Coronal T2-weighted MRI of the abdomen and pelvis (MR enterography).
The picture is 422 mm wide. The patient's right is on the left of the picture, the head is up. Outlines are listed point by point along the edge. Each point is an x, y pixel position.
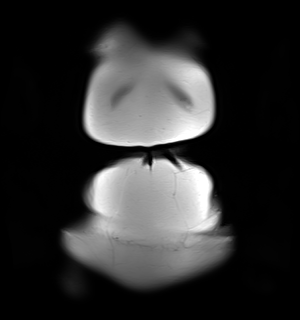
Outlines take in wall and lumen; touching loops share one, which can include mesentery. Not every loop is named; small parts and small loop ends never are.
No stomach, small bowel, colon or rectum is identified on this slice.